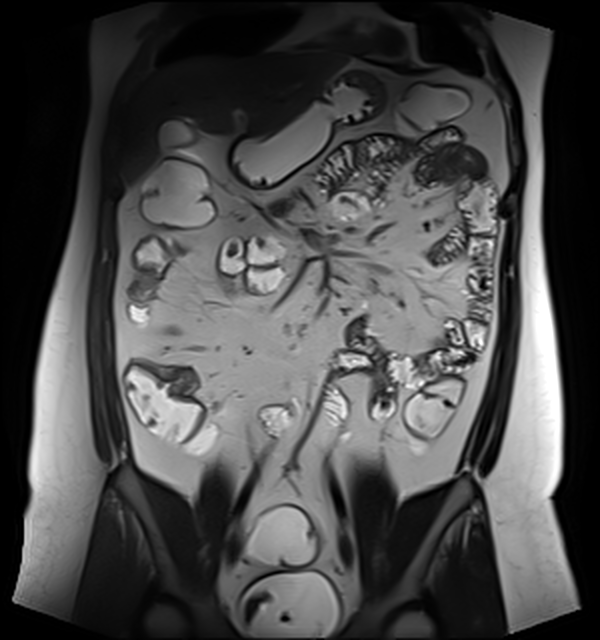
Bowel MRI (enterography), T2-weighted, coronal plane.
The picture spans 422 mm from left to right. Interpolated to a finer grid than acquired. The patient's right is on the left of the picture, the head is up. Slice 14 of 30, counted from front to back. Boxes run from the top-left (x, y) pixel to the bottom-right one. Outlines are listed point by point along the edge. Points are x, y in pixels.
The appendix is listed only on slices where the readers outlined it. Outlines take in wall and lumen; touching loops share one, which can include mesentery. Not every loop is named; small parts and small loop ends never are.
This slice shows the stomach on both sides of the midline, the small intestine on both sides of the midline, the cecum to the right of the midline, the ascending colon to the right of the midline, the transverse colon on both sides of the midline, the descending colon to the left of the midline and the sigmoid colon.
The stomach lies at outline 352,68 371,70 385,84 387,103 377,117 357,125 338,127 325,151 279,187 250,189 230,173 226,165 226,150 236,136 277,130 299,114 330,80.
The small intestine appears in 5 parts: outline 148,234 171,238 185,246 187,251 173,260 157,286 157,295 149,304 151,317 147,325 136,325 126,315 126,290 136,275 130,256 134,246; outline 156,364 191,366 201,382 195,397 176,395 172,386 158,377; box (216, 236) to (287, 295); box (258, 400) to (299, 437); outline 446,124 461,128 465,143 485,156 489,177 497,186 499,235 493,260 493,317 487,345 477,361 461,373 442,373 426,381 417,391 400,387 397,411 385,423 368,417 372,376 354,371 340,377 335,383 349,398 351,409 341,427 332,427 318,415 316,402 328,375 332,354 344,347 344,328 354,318 365,314 367,333 384,350 417,356 441,346 444,320 450,316 463,318 468,311 464,288 470,260 458,257 441,267 428,263 428,248 462,218 456,209 451,187 436,185 428,189 414,181 412,168 415,161 408,161 395,170 385,186 381,205 368,207 362,203 359,211 349,219 342,219 336,211 336,204 320,195 312,176 326,154 344,140 353,140 370,132 419,136, not counting the area inside outline 360,178 363,178 365,182 361,189 348,189 346,187 352,182 357,182.
The cecum lies at outline 158,380 169,384 172,396 193,396 205,408 205,421 197,433 179,447 168,445 148,433 134,417 126,399 128,392 141,392.
The ascending colon is seen at box (122, 356) to (157, 393).
The transverse colon lies in 2 separate regions: box (138, 152) to (217, 231); box (396, 82) to (473, 131).
The descending colon is seen at box (402, 374) to (465, 453).
The sigmoid colon lies in 2 separate regions: outline 206,422 215,422 219,430 215,447 203,455 186,453 180,446 193,438; box (244, 504) to (321, 569).